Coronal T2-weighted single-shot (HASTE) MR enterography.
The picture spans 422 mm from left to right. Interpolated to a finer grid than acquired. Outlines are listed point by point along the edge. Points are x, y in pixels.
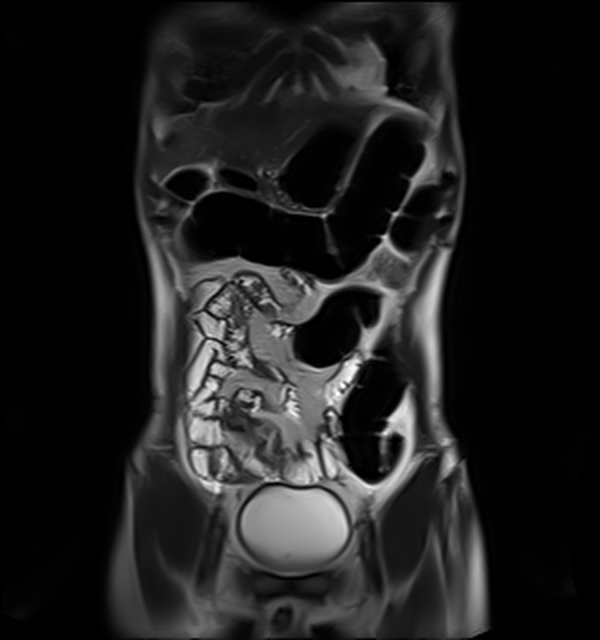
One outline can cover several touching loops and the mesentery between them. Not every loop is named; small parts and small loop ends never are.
This slice shows the stomach on both sides of the midline, the small intestine (jejunum and ileum) on both sides of the midline, the transverse colon on both sides of the midline, the descending colon to the left of the midline and the sigmoid colon.
The stomach is seen at outline 360,106 375,109 347,170 339,199 327,211 288,211 257,193 218,183 216,168 220,164 237,166 254,176 277,170 314,128 344,110.
Small intestine (jejunum and ileum), 3 separate parts: outline 240,270 257,272 267,282 275,299 283,306 280,320 290,324 305,322 295,330 293,339 278,339 268,333 270,320 257,309 247,320 253,353 260,360 277,366 297,386 301,419 294,421 282,411 278,399 279,383 256,377 247,369 234,369 223,380 217,393 229,398 238,388 259,390 273,410 262,411 259,415 281,430 284,446 293,448 300,440 316,437 326,407 322,386 350,352 359,350 365,358 339,408 337,443 343,452 347,471 337,479 324,479 305,489 258,479 251,483 226,483 217,493 212,493 200,483 188,463 184,433 184,374 194,355 188,327 188,288 212,276 229,280, excluding the area inside outline 228,436 241,438 241,445 237,449 232,449 228,445; outline 282,268 295,270 311,278 315,286 313,293 304,295 297,287 290,285 280,273; outline 380,252 389,252 409,266 409,277 401,287 392,289 370,277 372,260.
The transverse colon lies at outline 394,112 413,114 425,126 427,157 411,180 401,209 381,243 359,269 339,283 328,285 289,267 258,265 241,257 209,263 190,261 180,239 180,228 188,210 174,205 166,193 164,182 168,176 182,168 203,168 211,178 210,190 253,196 288,214 327,216 342,197 370,132 380,120.
The descending colon lies in 2 separate regions: outline 392,432 399,432 405,438 405,447 397,467 388,475 382,467 382,456 386,436; outline 420,184 439,186 443,205 429,224 429,229 417,249 400,253 384,236 402,209 408,190.
Sigmoid colon, 2 separate parts: outline 342,286 379,288 385,296 381,317 371,329 359,334 353,349 337,363 310,367 294,357 294,334 316,315 318,306; outline 390,326 395,328 395,337 391,341 399,346 399,353 409,370 409,381 399,407 387,418 387,427 383,430 383,435 387,435 383,442 381,467 387,477 381,483 368,485 350,471 340,447 340,410 346,394 356,383 360,368 374,357 372,352 378,349.